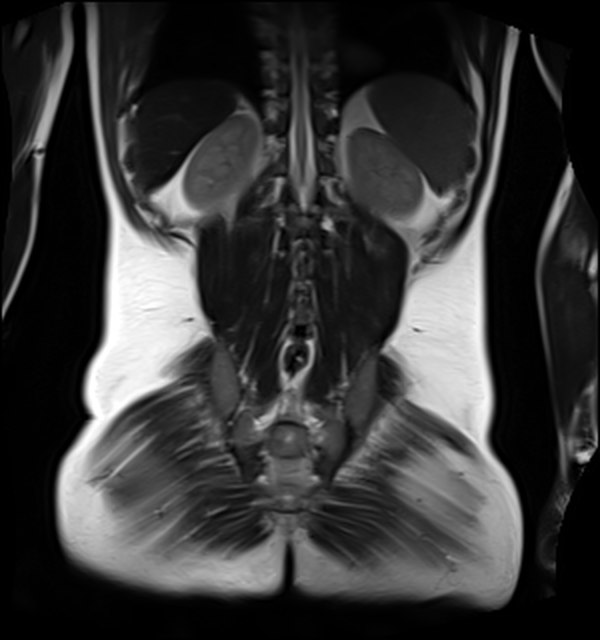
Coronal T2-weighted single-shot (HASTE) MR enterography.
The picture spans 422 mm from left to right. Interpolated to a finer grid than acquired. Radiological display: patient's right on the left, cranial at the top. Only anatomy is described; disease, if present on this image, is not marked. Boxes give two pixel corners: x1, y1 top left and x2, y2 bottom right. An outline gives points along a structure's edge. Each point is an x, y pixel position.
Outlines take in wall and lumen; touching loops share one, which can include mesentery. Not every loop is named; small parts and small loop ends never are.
None of the segments from stomach to rectum is seen here.